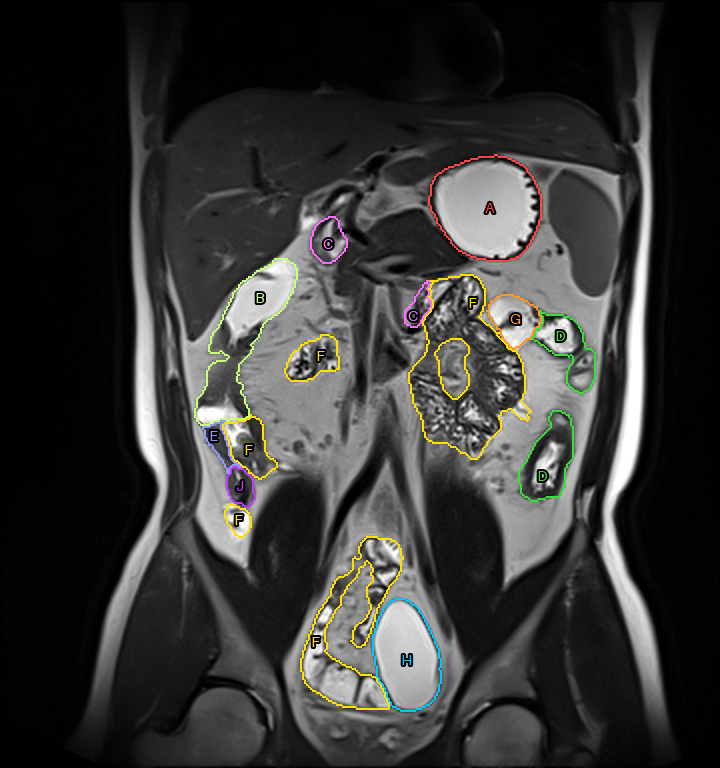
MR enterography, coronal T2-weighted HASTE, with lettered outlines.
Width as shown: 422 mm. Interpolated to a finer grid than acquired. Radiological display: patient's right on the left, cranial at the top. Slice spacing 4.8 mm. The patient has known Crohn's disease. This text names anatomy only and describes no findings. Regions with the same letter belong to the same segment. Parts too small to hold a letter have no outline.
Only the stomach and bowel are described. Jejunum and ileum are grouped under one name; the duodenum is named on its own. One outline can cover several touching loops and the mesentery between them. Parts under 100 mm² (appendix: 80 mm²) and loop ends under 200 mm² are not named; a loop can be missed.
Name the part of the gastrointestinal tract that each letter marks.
A: stomach
B: ascending colon
C: duodenum
D: descending colon
E: cecum
F: small intestine (jejunum and ileum)
G: transverse colon
H: sigmoid colon
J: appendix